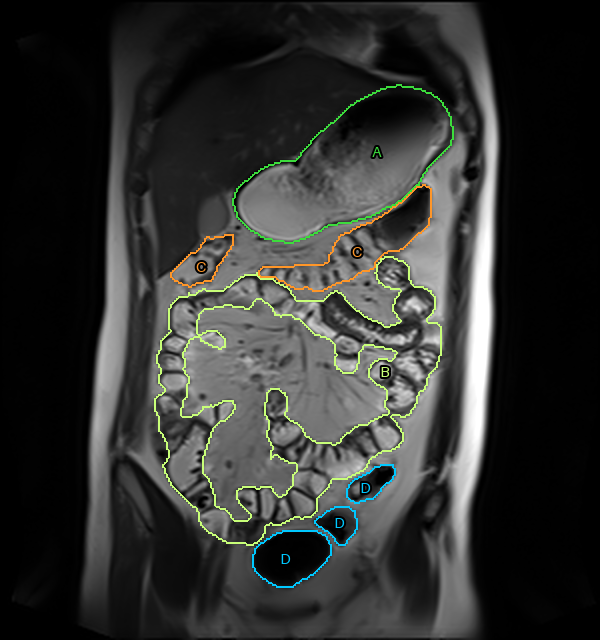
Coronal T2-weighted MRI of the abdomen and pelvis (MR enterography), with lettered outlines.
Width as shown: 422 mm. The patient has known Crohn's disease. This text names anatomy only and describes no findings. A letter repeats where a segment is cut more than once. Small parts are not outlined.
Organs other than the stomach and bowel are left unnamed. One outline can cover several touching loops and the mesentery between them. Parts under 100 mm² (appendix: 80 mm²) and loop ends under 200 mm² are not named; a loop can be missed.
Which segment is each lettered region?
A: stomach
B: jejunum/ileum
C: transverse colon
D: sigmoid colon